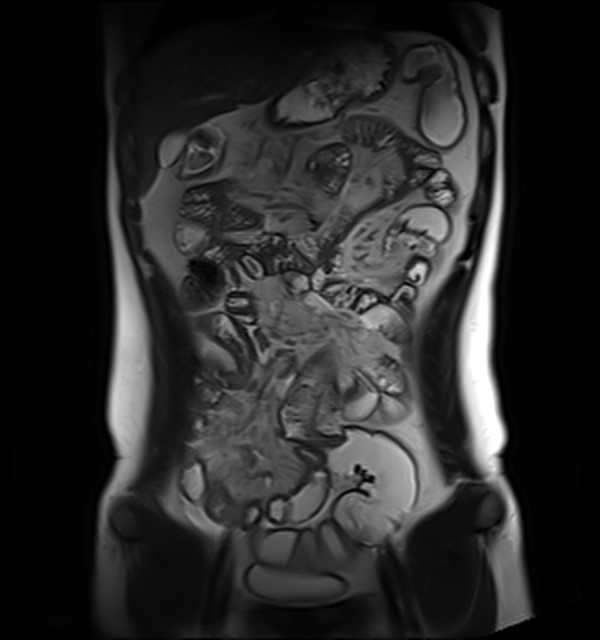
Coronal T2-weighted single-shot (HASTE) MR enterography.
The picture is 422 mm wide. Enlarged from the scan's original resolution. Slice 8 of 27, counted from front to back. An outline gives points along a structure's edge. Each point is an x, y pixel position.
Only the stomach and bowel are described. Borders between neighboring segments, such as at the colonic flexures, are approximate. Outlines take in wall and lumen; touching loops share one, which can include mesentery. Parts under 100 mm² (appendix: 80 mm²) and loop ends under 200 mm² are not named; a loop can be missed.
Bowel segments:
- Stomach: outline 386,34 393,34 401,42 399,75 379,99 358,101 333,121 315,127 297,131 270,131 266,127 264,108 274,94 322,62 351,50 362,40
- Small bowel: outline 358,112 381,114 393,120 414,140 441,152 445,169 457,186 457,201 447,208 453,222 453,233 431,260 431,277 415,296 411,315 403,318 411,330 411,343 386,339 377,329 356,319 351,309 336,307 311,289 305,295 290,293 288,282 283,277 266,275 250,281 243,289 253,296 253,311 263,329 269,330 278,340 289,340 295,347 276,351 273,359 265,363 236,365 228,357 226,348 202,327 204,316 219,308 226,295 226,284 220,279 220,264 203,255 182,255 174,247 172,222 180,219 176,215 176,204 188,186 205,184 214,178 237,176 241,185 228,191 227,197 263,214 265,225 259,228 262,232 285,232 285,241 293,248 294,254 325,266 330,276 364,288 375,288 384,296 389,294 402,281 406,264 416,254 403,241 382,249 380,238 386,226 410,204 432,202 415,185 408,183 410,172 402,171 400,156 391,147 372,151 367,145 350,145 355,160 353,177 345,188 345,195 335,199 330,199 322,189 326,170 323,167 310,169 306,165 306,160 320,146 340,141 338,124 346,116; outline 292,444 305,444 319,452 321,463 335,474 327,507 307,523 280,527 268,523 264,517 257,525 245,529 224,527 204,517 197,499 188,501 178,493 176,468 184,463 188,454 197,454 205,462 205,479 221,482 236,504 246,500 265,504 270,496 289,492 306,469 306,464 292,453; outline 194,376 203,376 206,384 221,390 221,399 215,403 202,399 200,384 194,383; outline 382,354 399,362 405,374 407,387 403,401 411,406 411,421 403,427 390,427 384,425 376,413 365,423 344,423 340,419 340,406 354,391 356,374 363,374 364,364
- Transverse colon: outline 206,124 225,126 225,163 213,175 178,181 176,172 182,163 182,152 188,134 194,128; outline 422,40 447,42 457,58 457,71 438,75 421,87 417,83 408,85 400,73 402,46 406,42
- Descending colon: outline 454,72 459,72 463,80 469,106 469,129 449,153 442,153 414,131 418,90 434,78
- Sigmoid colon: outline 324,346 329,346 335,354 337,381 319,396 317,429 322,434 339,434 344,424 355,424 366,430 385,430 397,436 417,464 417,499 393,543 364,545 359,555 333,569 270,567 256,561 250,553 246,530 252,526 315,526 326,519 334,498 349,490 356,481 343,473 334,473 322,463 319,451 305,443 284,441 278,433 278,404 290,389 292,378 300,373 308,358